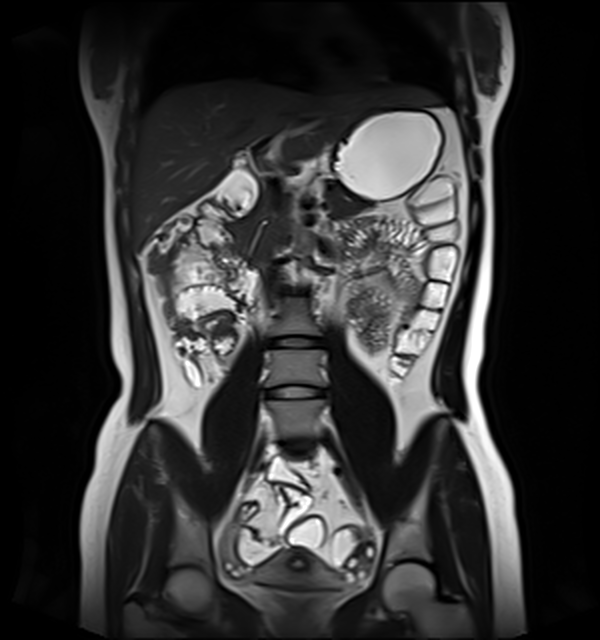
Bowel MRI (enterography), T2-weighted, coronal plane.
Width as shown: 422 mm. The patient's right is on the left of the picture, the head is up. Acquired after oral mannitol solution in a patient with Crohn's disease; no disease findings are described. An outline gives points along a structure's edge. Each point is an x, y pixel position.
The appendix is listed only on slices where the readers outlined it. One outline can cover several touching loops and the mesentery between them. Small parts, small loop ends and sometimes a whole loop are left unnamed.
Seen on this image: the stomach on the left side, the duodenum on the right side, the jejunum/ileum on both sides, the ascending colon on the right side, the transverse colon on both sides, the descending colon on the left side and the sigmoid colon.
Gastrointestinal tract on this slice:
- Stomach: outline 392,108 415,108 435,114 445,132 443,153 433,173 403,197 391,201 368,201 350,193 338,181 330,169 330,156 336,142 356,122 368,114
- Duodenum: outline 238,166 249,168 259,182 259,199 255,207 245,217 227,224 231,249 261,270 257,307 251,313 228,293 224,272 214,263 212,254 194,239 196,206 209,198 216,184
- Jejunum/ileum: outline 196,264 207,268 208,282 225,286 227,293 249,312 247,321 235,326 239,336 237,343 223,361 218,361 206,340 190,329 190,320 178,301 180,292 190,283 190,270; outline 274,484 289,484 302,494 311,494 313,505 309,511 296,517 285,532 285,539 293,547 280,549 261,565 246,567 234,553 234,512 240,502 257,500 259,511 251,518 249,525 257,528 262,536 275,538 278,535 278,524 274,516 278,502 272,489; outline 358,216 415,220 427,240 427,251 411,262 413,273 419,280 415,295 396,293 381,275 369,280 387,290 393,298 387,345 373,355 366,353 360,345 356,330 348,321 346,307 352,297 348,278 344,275 346,220
- Ascending colon: outline 162,226 167,226 171,239 179,250 173,270 173,291 189,320 189,329 203,338 207,346 203,356 205,383 199,389 192,387 184,379 180,364 176,363 170,353 170,340 176,332 166,323 158,282 148,271 150,240
- Transverse colon: outline 182,214 193,216 193,241 189,247 180,251 166,224; outline 436,174 449,176 457,184 457,195 412,217 404,203 406,196
- Descending colon: outline 456,196 459,237 455,243 459,248 459,261 451,291 429,345 415,360 409,373 403,379 396,379 388,367 392,338 404,310 412,305 420,286 426,281 422,262 430,247 422,226 414,218
- Sigmoid colon: outline 272,456 277,456 297,470 305,478 311,493 302,493 289,483 264,483 264,466; outline 310,514 317,514 325,520 326,544 332,532 344,524 353,524 359,528 361,545 345,567 332,569 324,563 322,554 311,547 290,545 286,532 296,520